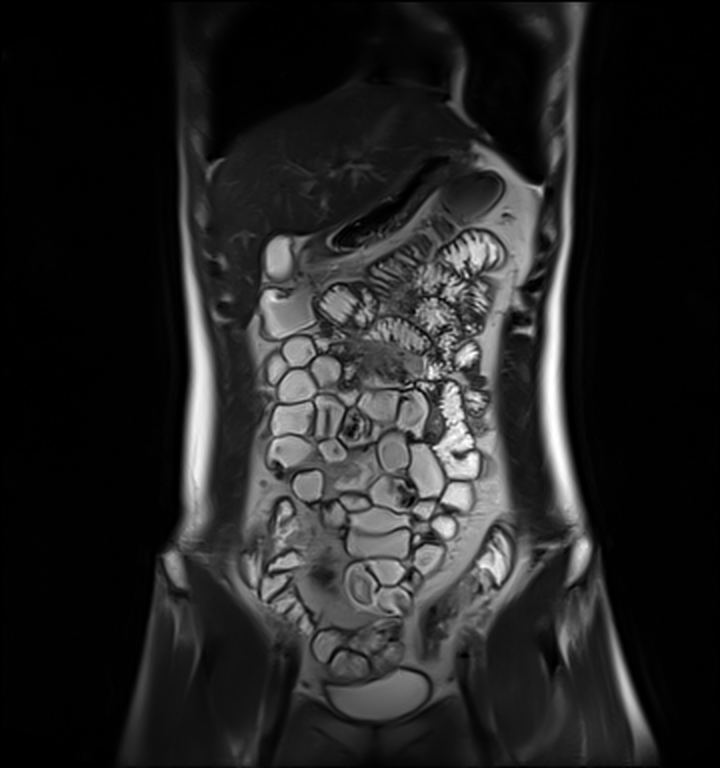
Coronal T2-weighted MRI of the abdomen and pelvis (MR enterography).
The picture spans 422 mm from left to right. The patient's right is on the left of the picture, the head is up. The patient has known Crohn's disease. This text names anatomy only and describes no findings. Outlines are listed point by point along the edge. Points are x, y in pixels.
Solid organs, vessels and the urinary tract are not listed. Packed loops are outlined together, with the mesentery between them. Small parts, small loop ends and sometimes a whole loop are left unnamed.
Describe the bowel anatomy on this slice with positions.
The stomach is seen at outline (450, 146) (467, 146) (475, 159) (439, 192) (435, 201) (432, 195) (403, 227) (349, 255) (319, 263) (308, 261) (304, 251) (308, 240) (387, 200) (428, 154).
The jejunum/ileum occupies outline (468, 228) (493, 232) (507, 252) (505, 263) (485, 274) (495, 284) (495, 299) (483, 331) (475, 338) (481, 348) (479, 373) (485, 378) (489, 394) (487, 431) (477, 438) (477, 447) (487, 456) (487, 465) (473, 482) (473, 509) (461, 518) (457, 535) (445, 544) (443, 565) (413, 596) (401, 628) (405, 651) (399, 667) (371, 683) (334, 685) (326, 668) (312, 657) (310, 638) (270, 611) (254, 591) (262, 583) (262, 568) (270, 551) (266, 537) (270, 508) (276, 498) (289, 496) (299, 522) (299, 531) (289, 543) (305, 560) (293, 572) (293, 583) (303, 603) (315, 614) (317, 627) (359, 630) (370, 623) (370, 616) (360, 611) (348, 595) (344, 570) (350, 556) (338, 534) (326, 529) (318, 512) (298, 501) (290, 486) (276, 479) (264, 465) (264, 442) (260, 437) (264, 420) (258, 399) (264, 379) (262, 362) (288, 338) (311, 334) (316, 329) (320, 319) (318, 294) (328, 286) (361, 280) (368, 264) (414, 236) (425, 234) (434, 244) (441, 244), not counting the area inside outline (384, 346) (393, 346) (404, 354) (417, 356) (419, 358) (419, 369) (412, 373) (397, 359) (382, 359) (379, 363) (372, 365) (370, 363) (370, 352) (374, 348) (383, 348), outline (454, 374) (461, 374) (465, 380) (465, 385) (462, 385) (454, 377) and outline (318, 462) (328, 466) (343, 468) (341, 473) (333, 480) (333, 489) (335, 490) (333, 497) (328, 497) (327, 499) (324, 497) (326, 493) (326, 474) (321, 467) (318, 467).
Cecum: outline (256, 534) (261, 534) (267, 542) (261, 583) (255, 589) (246, 589) (238, 575) (238, 552).
The transverse colon appears in 2 parts: outline (348, 264) (359, 264) (359, 273) (347, 279) (322, 281) (313, 290) (317, 308) (315, 325) (281, 341) (264, 341) (258, 335) (256, 312) (264, 288) (297, 288) (304, 285) (306, 276) (312, 272); outline (468, 168) (495, 170) (505, 180) (505, 193) (499, 203) (479, 221) (458, 227) (443, 239) (435, 233) (416, 231) (416, 220) (427, 216) (440, 192).
The sigmoid colon is seen at outline (500, 518) (517, 526) (517, 559) (509, 581) (499, 591) (478, 595) (462, 605) (437, 657) (422, 661) (416, 651) (422, 608) (466, 569) (490, 524).